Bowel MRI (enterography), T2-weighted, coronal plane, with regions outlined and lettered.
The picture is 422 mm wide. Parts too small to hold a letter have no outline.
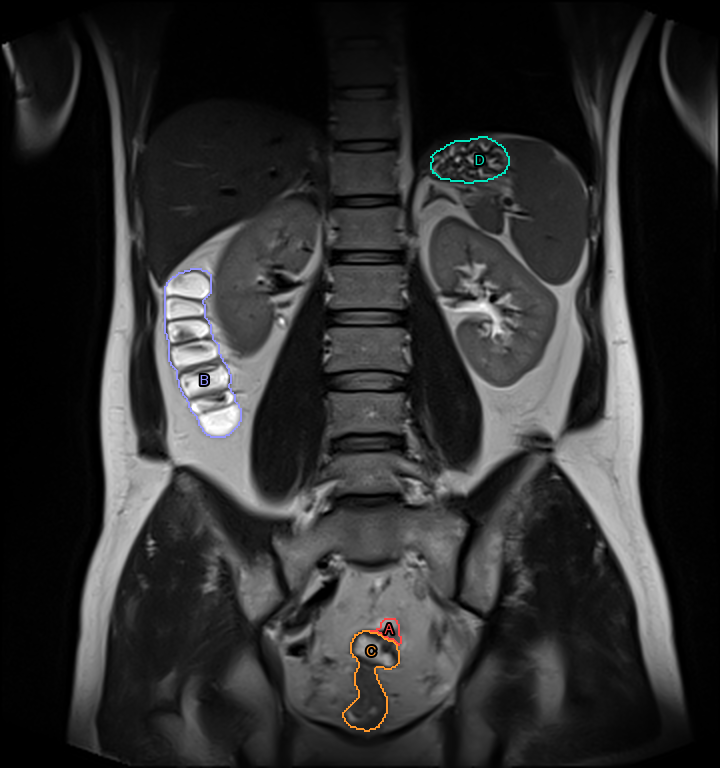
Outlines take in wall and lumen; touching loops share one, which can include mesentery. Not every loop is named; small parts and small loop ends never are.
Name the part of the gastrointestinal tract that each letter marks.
A: sigmoid colon
B: ascending colon
C: rectum
D: stomach